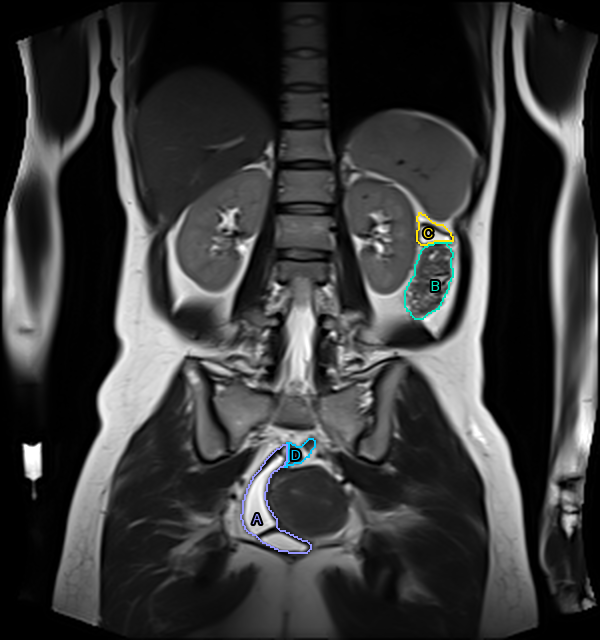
Coronal T2-weighted single-shot (HASTE) MR enterography, with regions outlined and lettered.
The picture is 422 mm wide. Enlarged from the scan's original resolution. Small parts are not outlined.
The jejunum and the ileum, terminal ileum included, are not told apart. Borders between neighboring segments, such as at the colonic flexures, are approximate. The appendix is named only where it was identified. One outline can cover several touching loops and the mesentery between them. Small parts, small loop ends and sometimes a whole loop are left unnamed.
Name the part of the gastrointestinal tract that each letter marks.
A: rectum
B: small intestine
C: descending colon
D: sigmoid colon